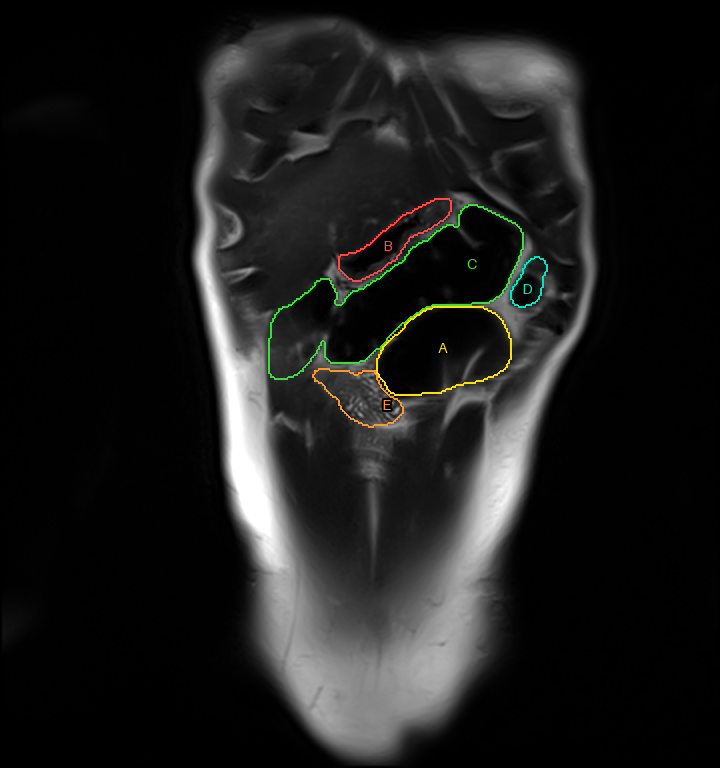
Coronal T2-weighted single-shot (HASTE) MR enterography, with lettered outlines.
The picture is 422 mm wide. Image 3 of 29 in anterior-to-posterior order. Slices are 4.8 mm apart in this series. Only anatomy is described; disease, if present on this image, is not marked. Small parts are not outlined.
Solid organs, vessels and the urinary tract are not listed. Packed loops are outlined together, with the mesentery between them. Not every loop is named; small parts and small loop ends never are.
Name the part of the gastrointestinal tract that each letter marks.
A: sigmoid colon
B: stomach
C: transverse colon
D: descending colon
E: small intestine